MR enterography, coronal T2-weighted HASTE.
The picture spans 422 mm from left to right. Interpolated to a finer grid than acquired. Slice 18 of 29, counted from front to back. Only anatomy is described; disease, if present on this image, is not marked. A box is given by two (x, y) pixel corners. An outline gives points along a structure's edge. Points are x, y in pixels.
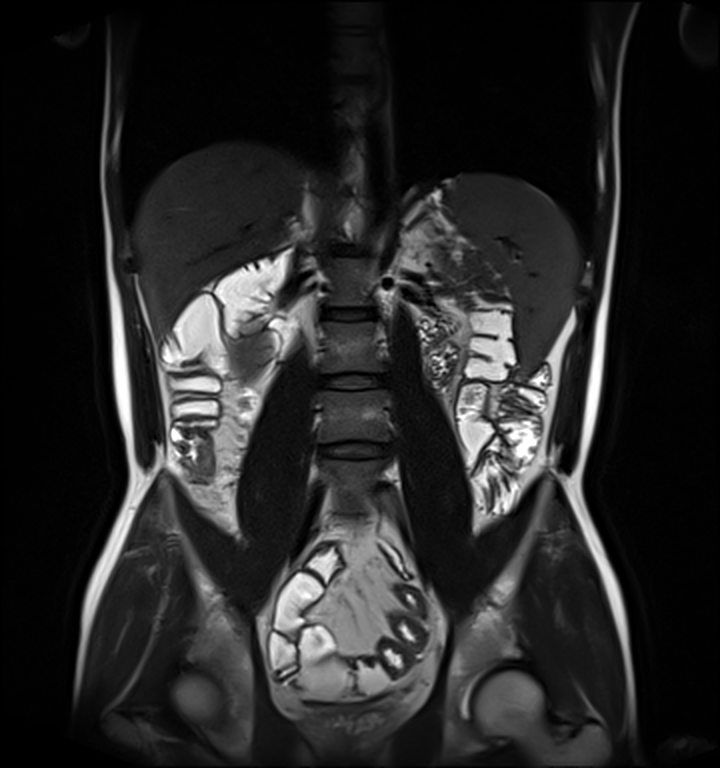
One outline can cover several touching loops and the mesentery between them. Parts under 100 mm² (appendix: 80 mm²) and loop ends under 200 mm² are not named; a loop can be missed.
The duodenum lies at outline (292, 242) (299, 242) (299, 251) (285, 283) (273, 298) (273, 311) (293, 316) (299, 322) (301, 335) (279, 367) (266, 375) (266, 344) (255, 333) (230, 339) (222, 331) (222, 308) (212, 286) (234, 266).
The jejunum/ileum lies in 4 separate regions: outline (320, 542) (337, 546) (345, 567) (307, 612) (307, 619) (329, 628) (342, 656) (377, 652) (379, 667) (392, 680) (401, 676) (377, 697) (350, 693) (320, 699) (295, 685) (278, 683) (268, 665) (266, 636) (278, 590); outline (378, 540) (387, 540) (393, 546) (403, 569) (409, 572) (411, 579) (404, 579) (392, 569) (392, 564) (380, 549); box (416, 312)-(459, 391); outline (540, 362) (549, 364) (551, 383) (541, 414) (543, 431) (537, 453) (517, 470) (519, 487) (511, 509) (499, 515) (484, 515) (476, 507) (470, 474) (478, 469) (484, 448) (496, 437) (490, 412) (498, 388) (518, 366) (535, 368).
The cecum is seen at outline (188, 438) (213, 470) (213, 477) (207, 485) (190, 483) (174, 455) (176, 448).
The ascending colon occupies box (158, 290)-(227, 469).
The descending colon occupies outline (476, 296) (513, 302) (517, 365) (507, 381) (492, 385) (489, 390) (489, 417) (495, 433) (479, 452) (475, 467) (466, 469) (452, 415) (452, 398) (468, 355) (472, 335) (468, 316).
The sigmoid colon occupies box (376, 584)-(429, 679).